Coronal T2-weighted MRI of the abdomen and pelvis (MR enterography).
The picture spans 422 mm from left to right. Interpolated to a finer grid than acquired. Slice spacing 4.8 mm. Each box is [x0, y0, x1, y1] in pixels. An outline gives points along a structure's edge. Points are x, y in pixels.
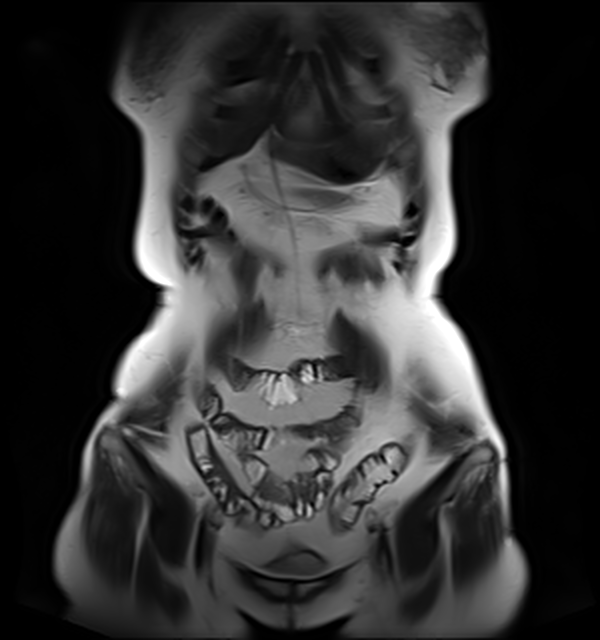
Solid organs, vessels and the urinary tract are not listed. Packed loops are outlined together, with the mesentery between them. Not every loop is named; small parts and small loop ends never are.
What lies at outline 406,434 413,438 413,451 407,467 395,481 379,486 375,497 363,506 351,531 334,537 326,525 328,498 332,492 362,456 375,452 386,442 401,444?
Sigmoid colon.
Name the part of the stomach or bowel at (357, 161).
Stomach.
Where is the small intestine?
Outline 222,352 227,352 232,358 239,358 250,368 267,368 276,372 283,372 300,358 323,360 328,356 348,352 367,352 373,356 379,368 379,383 361,400 361,405 365,408 365,419 351,432 351,441 345,451 341,452 341,465 331,472 333,483 327,486 327,495 321,507 316,507 309,519 298,515 284,523 281,529 270,527 265,535 260,535 253,529 236,527 234,516 222,511 216,496 206,487 196,466 190,461 186,428 192,422 205,426 213,447 223,458 229,473 239,487 251,496 254,486 248,481 244,464 236,457 232,446 218,437 218,432 208,423 210,418 204,417 196,407 196,402 204,391 204,382 209,380 221,396 224,410 233,412 242,422 275,428 273,441 267,449 249,451 265,460 269,473 279,478 280,482 291,480 299,484 294,479 296,472 313,472 318,467 306,455 306,450 317,446 320,438 302,441 290,437 284,431 284,426 311,424 333,418 352,401 354,380 344,377 337,381 320,379 317,383 302,383 297,388 297,401 289,405 270,407 260,399 259,391 234,389 220,366 214,363; box [304, 190, 351, 205].
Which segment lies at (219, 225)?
Transverse colon.
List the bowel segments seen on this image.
Seen on this image: the stomach, the small intestine on both sides, the transverse colon on the right side and the sigmoid colon on the left side.